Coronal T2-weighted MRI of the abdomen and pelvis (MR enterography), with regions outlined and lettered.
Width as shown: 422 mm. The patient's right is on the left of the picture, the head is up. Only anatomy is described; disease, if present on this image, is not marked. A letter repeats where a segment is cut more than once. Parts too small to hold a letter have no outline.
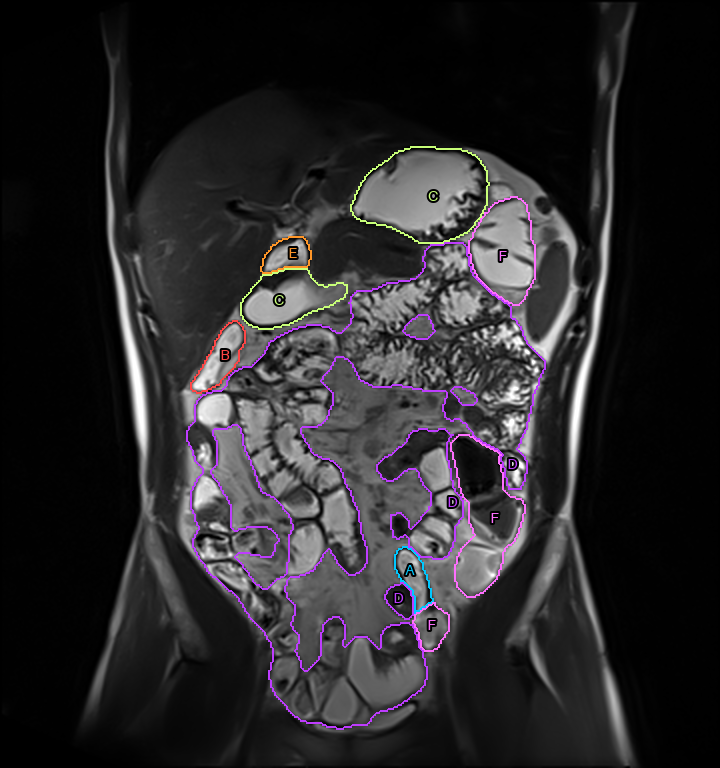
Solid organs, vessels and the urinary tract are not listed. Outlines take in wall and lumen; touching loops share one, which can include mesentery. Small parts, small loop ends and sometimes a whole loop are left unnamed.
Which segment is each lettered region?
A: sigmoid colon
B: transverse colon
C: stomach
D: jejunum/ileum
E: duodenum
F: descending colon